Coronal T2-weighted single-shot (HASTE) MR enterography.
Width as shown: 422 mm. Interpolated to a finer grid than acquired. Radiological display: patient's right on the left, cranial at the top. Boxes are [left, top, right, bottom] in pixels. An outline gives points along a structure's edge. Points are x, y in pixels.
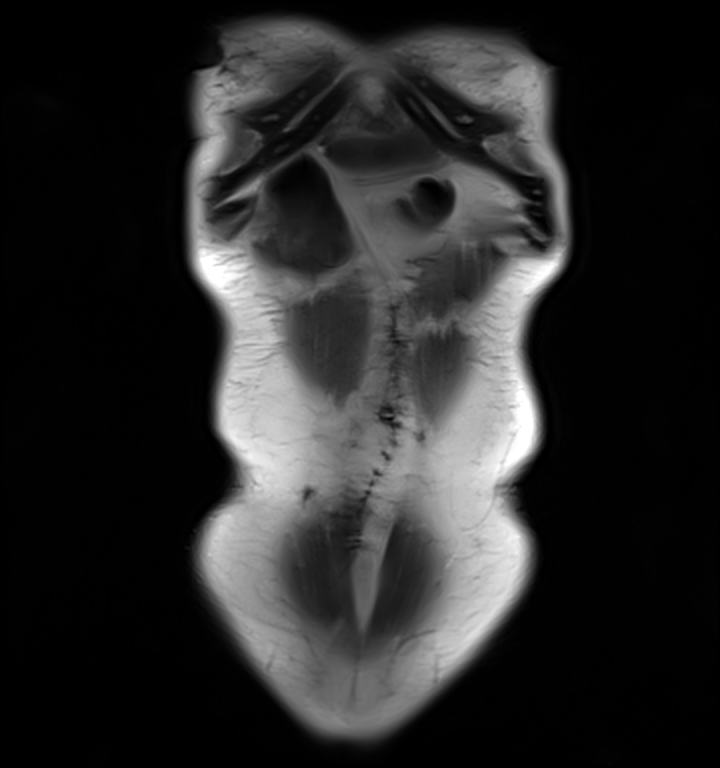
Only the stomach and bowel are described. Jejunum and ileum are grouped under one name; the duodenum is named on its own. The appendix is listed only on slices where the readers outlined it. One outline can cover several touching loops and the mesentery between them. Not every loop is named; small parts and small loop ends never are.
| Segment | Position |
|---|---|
| stomach | box [328, 138, 431, 167] |
| transverse colon | box [270, 154, 341, 221]; box [412, 178, 455, 221] |